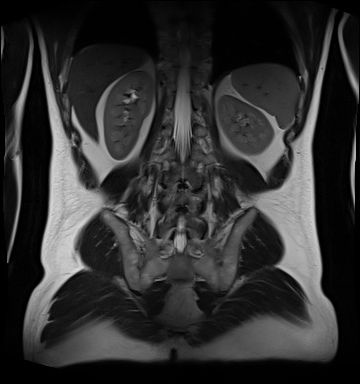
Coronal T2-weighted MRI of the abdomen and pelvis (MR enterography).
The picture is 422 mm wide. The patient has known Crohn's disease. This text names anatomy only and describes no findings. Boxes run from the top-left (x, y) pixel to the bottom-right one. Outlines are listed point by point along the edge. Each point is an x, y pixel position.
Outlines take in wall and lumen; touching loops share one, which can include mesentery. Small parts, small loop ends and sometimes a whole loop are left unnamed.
None of the segments from stomach to rectum is seen here.